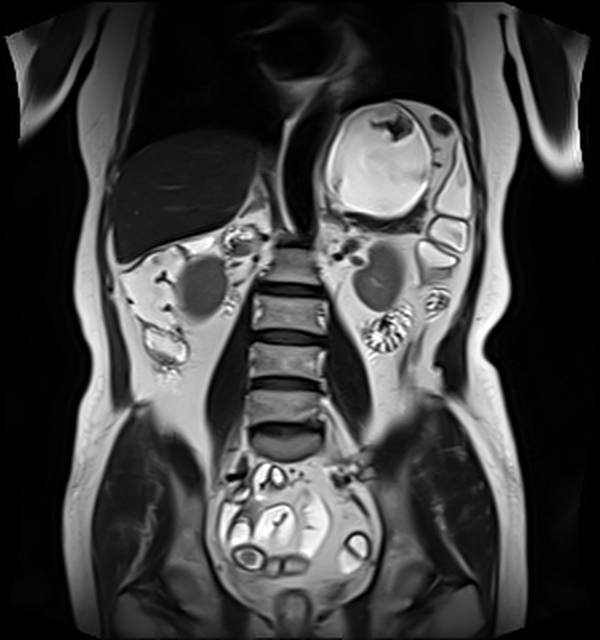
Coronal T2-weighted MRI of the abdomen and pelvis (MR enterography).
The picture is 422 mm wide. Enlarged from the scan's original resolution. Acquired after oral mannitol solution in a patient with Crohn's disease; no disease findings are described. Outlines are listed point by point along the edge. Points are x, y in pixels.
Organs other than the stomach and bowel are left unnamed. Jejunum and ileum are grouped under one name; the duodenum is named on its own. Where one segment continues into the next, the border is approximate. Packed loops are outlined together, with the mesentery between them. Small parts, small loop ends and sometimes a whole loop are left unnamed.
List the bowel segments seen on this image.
The slice passes through the stomach, the duodenum on the patient's right, the small intestine on both sides of the midline, the cecum on the patient's right, the ascending colon on the patient's right, the descending colon on the patient's left, the sigmoid colon on both sides of the midline and the rectum.
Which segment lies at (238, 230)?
Duodenum.
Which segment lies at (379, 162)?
Stomach.
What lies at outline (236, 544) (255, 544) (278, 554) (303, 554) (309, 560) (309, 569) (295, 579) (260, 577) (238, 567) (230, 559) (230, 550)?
Sigmoid colon.
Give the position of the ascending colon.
Outline (202, 238) (211, 238) (213, 245) (190, 259) (187, 269) (175, 282) (175, 317) (189, 344) (189, 357) (185, 363) (177, 359) (158, 359) (154, 363) (142, 343) (142, 324) (128, 309) (124, 299) (120, 272) (148, 254) (161, 252) (166, 246) (199, 242).